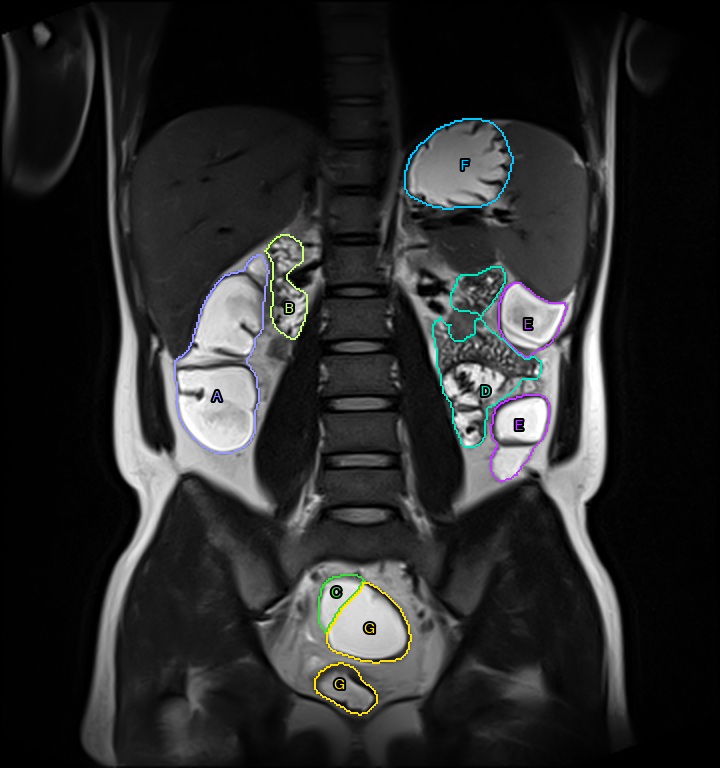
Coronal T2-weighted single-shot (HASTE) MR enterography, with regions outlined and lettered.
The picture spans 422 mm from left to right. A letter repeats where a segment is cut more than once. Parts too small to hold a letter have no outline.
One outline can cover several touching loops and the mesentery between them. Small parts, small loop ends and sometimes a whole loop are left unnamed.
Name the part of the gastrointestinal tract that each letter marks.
A: ascending colon
B: duodenum
C: sigmoid colon
D: small intestine
E: descending colon
F: stomach
G: rectum